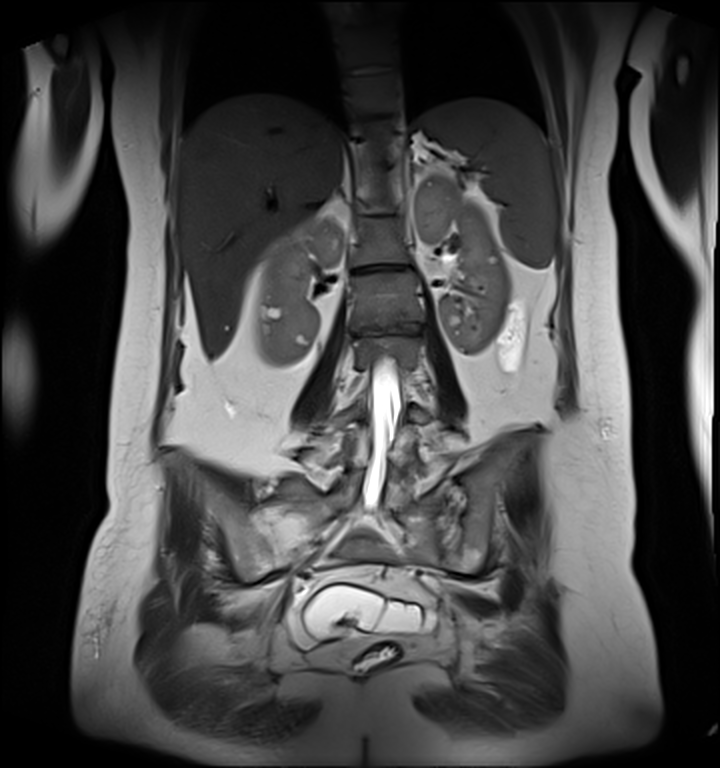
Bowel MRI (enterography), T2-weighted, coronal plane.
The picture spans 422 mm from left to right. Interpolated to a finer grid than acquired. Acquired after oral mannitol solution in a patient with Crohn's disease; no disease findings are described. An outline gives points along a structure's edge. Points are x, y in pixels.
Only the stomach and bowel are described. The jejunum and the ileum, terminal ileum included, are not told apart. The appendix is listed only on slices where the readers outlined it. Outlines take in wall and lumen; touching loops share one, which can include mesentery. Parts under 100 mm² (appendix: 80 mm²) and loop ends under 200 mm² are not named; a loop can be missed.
Seen on this image: the stomach on the left side, the descending colon on the left side, the sigmoid colon and the rectum.
The stomach lies at outline (414, 130) (423, 130) (432, 140) (455, 152) (457, 161) (416, 167) (410, 161) (408, 151) (408, 136).
The descending colon lies at outline (512, 300) (521, 300) (525, 304) (529, 314) (529, 333) (523, 365) (515, 373) (504, 373) (496, 363) (496, 338).
The sigmoid colon occupies outline (346, 582) (377, 590) (388, 598) (417, 602) (437, 616) (437, 625) (433, 631) (419, 635) (346, 629) (342, 623) (350, 601) (350, 586).
Rectum, 2 separate parts: outline (332, 582) (345, 582) (349, 586) (349, 601) (341, 618) (345, 633) (341, 639) (320, 643) (310, 637) (302, 625) (302, 606) (318, 588); outline (384, 640) (399, 644) (403, 655) (393, 663) (363, 673) (352, 671) (350, 666) (356, 656).